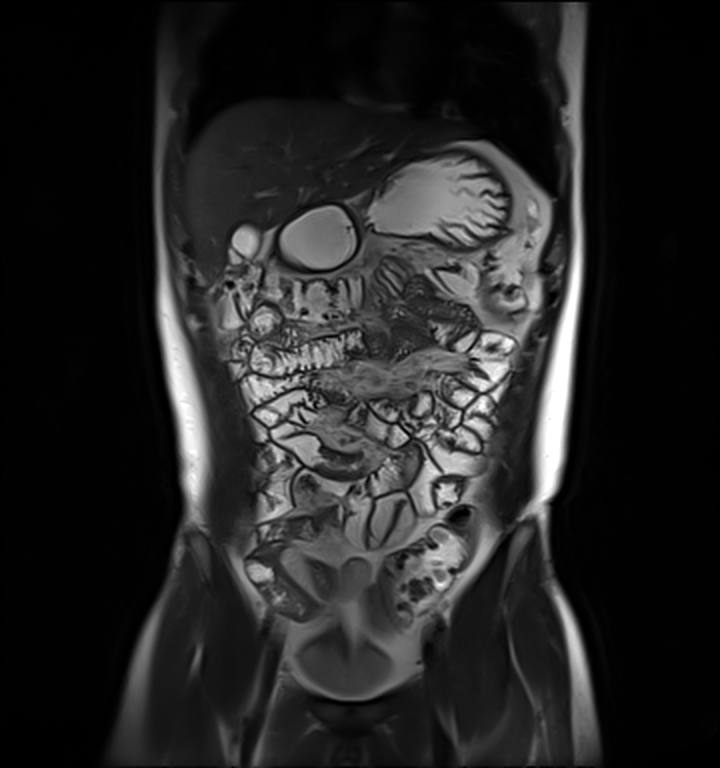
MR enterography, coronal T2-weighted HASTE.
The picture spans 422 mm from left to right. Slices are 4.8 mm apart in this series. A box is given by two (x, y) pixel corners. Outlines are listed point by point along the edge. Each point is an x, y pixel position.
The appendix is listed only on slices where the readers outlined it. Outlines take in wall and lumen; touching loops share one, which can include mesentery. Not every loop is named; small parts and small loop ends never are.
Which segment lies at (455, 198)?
Stomach.
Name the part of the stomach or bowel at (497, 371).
Small intestine.
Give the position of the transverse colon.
Outline (248, 262) (261, 262) (294, 278) (337, 276) (344, 272) (363, 274) (363, 309) (347, 321) (314, 323) (290, 319) (275, 305) (260, 303) (237, 329) (222, 329) (212, 294) (222, 283) (228, 264); outline (454, 256) (479, 264) (475, 295) (467, 299) (442, 293) (425, 279) (420, 279) (418, 270) (447, 264).
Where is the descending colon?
Box (476, 220)-(541, 319).
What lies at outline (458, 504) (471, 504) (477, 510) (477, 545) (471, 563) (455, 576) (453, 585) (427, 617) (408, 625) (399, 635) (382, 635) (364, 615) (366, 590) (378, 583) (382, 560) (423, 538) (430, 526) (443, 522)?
Sigmoid colon.
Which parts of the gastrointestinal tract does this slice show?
This slice shows the stomach on both sides of the midline, the small intestine on both sides of the midline, the transverse colon on both sides of the midline, the descending colon to the left of the midline and the sigmoid colon.